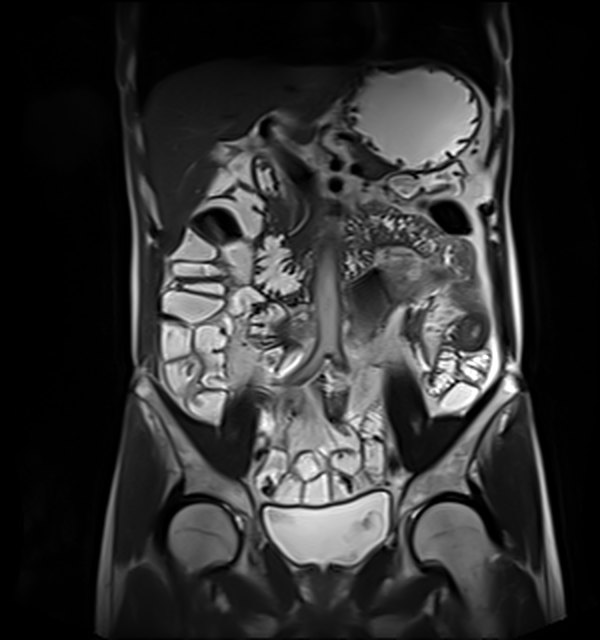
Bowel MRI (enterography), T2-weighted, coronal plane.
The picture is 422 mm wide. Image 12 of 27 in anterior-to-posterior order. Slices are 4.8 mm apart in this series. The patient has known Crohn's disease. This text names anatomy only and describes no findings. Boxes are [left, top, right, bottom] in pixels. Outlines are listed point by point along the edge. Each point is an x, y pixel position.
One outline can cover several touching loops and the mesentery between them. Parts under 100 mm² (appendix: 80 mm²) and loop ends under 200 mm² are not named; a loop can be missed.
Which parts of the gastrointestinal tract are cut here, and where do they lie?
Seen on this image: the stomach, the duodenum on both sides of the midline, the small bowel on both sides of the midline, the ascending colon on the patient's right, the transverse colon on the patient's right, the descending colon on the patient's left and the sigmoid colon.
Stomach: box [344, 64, 481, 171].
The duodenum appears in 2 parts: outline 260,154 275,168 279,182 277,191 287,214 285,235 295,259 301,262 308,250 315,252 315,275 307,284 311,297 295,305 288,305 283,299 274,301 252,281 258,265 258,244 254,238 259,240 266,233 264,194 258,189 256,173 256,156; outline 356,206 362,214 367,214 369,227 375,237 369,248 369,263 363,273 355,281 344,283 340,273 342,222.
The small bowel lies in 3 separate regions: outline 250,282 274,302 283,300 288,306 313,298 311,303 319,320 319,343 311,359 287,383 276,383 260,365 260,352 246,339 244,330 238,329 225,350 227,391 231,395 223,396 221,419 210,423 205,417 196,417 186,411 183,395 170,395 164,389 160,322 156,322 171,318 182,326 197,330 200,324 224,307 228,290 241,288; box [246, 384, 391, 507]; outline 368,200 391,204 406,214 423,216 439,226 443,239 448,242 463,238 473,244 477,254 475,271 479,274 479,291 489,318 487,345 491,365 483,383 478,385 467,379 458,379 439,397 426,391 422,376 436,363 440,330 450,318 457,318 462,312 454,305 454,286 432,283 424,269 424,258 409,249 399,245 386,247 370,263 370,248 376,236 370,227 368,214 358,209 360,202.
The ascending colon occupies outline 240,148 247,148 255,154 257,189 263,194 263,227 249,241 238,237 235,243 217,246 221,250 219,261 223,264 223,283 227,286 223,307 217,313 199,327 184,325 177,317 160,319 160,300 172,281 172,264 168,256 180,243 184,222 202,201 216,170.
Transverse colon: outline 238,238 257,246 257,265 249,283 230,287 224,283 224,264 220,261 222,250 218,246 235,244.
The descending colon occupies outline 452,160 459,160 467,170 465,187 457,201 469,216 469,235 448,235 427,211 411,203 398,203 386,195 386,178 390,174 423,172 445,166.
The sigmoid colon appears in 3 parts: outline 328,358 333,360 333,367 351,388 351,395 343,410 345,419 341,423 324,415 318,394 312,385 312,380; outline 398,262 409,266 405,281 413,282 419,288 420,296 433,298 421,332 427,357 431,360 427,371 420,371 414,365 410,346 402,339 405,305 395,308 393,321 367,345 356,347 348,337 350,322 342,313 342,290 351,286 364,272 386,264 395,266; outline 458,380 477,384 479,395 465,411 444,413 438,409 438,398.